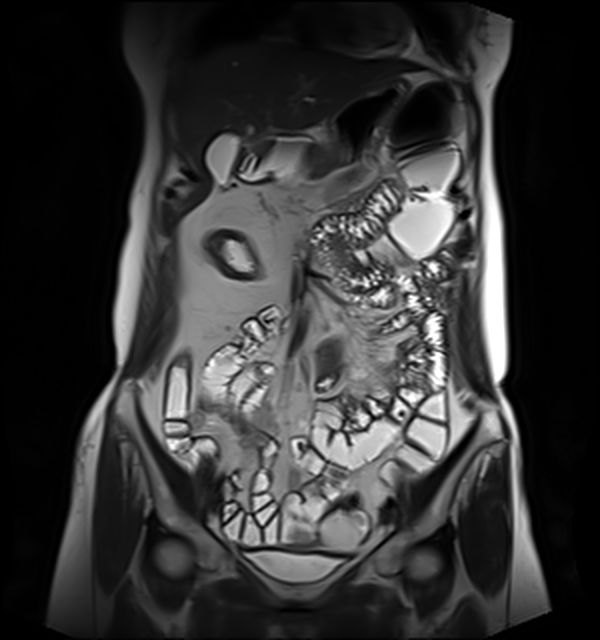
Magnetic resonance enterography at 3 T, coronal T2 HASTE.
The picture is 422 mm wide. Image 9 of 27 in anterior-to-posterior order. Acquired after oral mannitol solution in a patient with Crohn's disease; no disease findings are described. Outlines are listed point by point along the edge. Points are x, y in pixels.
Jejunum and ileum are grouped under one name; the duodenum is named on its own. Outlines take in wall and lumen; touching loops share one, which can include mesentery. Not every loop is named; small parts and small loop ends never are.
Seen on this image: the stomach on both sides, the jejunum/ileum on both sides, the transverse colon on both sides and the sigmoid colon.
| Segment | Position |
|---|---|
| stomach | outline 396,78 407,80 409,91 389,116 381,141 355,161 336,167 323,177 295,183 272,181 248,185 232,175 238,146 246,138 264,132 289,132 311,136 318,144 329,144 332,138 328,120 344,104 360,92 387,86 |
| jejunum/ileum | outline 182,348 191,352 191,433 194,436 211,436 219,444 219,455 202,459 199,465 190,465 174,455 166,447 162,431 166,366; outline 382,178 395,178 403,186 405,195 399,207 385,220 383,229 356,245 351,255 362,266 403,264 395,266 397,271 409,274 418,262 431,258 442,246 451,246 455,250 457,269 449,284 447,300 447,383 445,387 426,393 417,402 399,439 391,447 375,461 349,474 339,499 317,520 315,533 300,533 289,545 246,547 230,541 220,527 220,508 224,503 222,482 228,474 239,470 241,489 235,494 235,499 244,510 249,510 250,480 260,460 253,447 244,447 240,443 240,436 225,419 200,407 200,400 204,397 202,368 214,350 231,342 240,333 240,324 246,318 270,304 281,308 285,317 279,331 264,341 249,358 250,362 265,360 275,366 265,399 251,421 258,430 271,434 279,442 277,457 271,466 273,479 269,491 273,497 279,500 290,489 290,470 297,468 300,486 309,480 310,474 296,465 290,453 290,438 305,436 310,431 310,418 318,398 329,398 342,390 363,398 368,392 385,386 388,383 386,368 396,357 396,344 404,337 403,333 394,333 372,341 370,332 402,306 362,309 344,303 320,275 308,243 310,228 322,216 339,212 350,198; outline 332,338 341,340 339,379 329,391 316,393 314,380 320,373 316,350 322,342 |
| transverse colon | outline 210,228 227,228 241,232 251,244 263,275 251,281 230,279 222,275 204,255 202,242 204,234; outline 428,82 445,82 453,92 451,137 461,150 463,160 461,175 451,190 455,223 439,249 423,261 362,265 354,259 352,250 384,229 386,220 400,207 406,195 406,186 384,143 388,120 418,86 |
| sigmoid colon | outline 352,492 361,494 363,507 371,516 371,535 355,551 338,553 320,543 316,526 322,514 336,500; outline 440,388 447,390 449,398 449,441 443,455 421,473 406,467 395,487 384,491 378,481 378,468 388,458 394,457 396,448 404,441 402,430 418,402 |